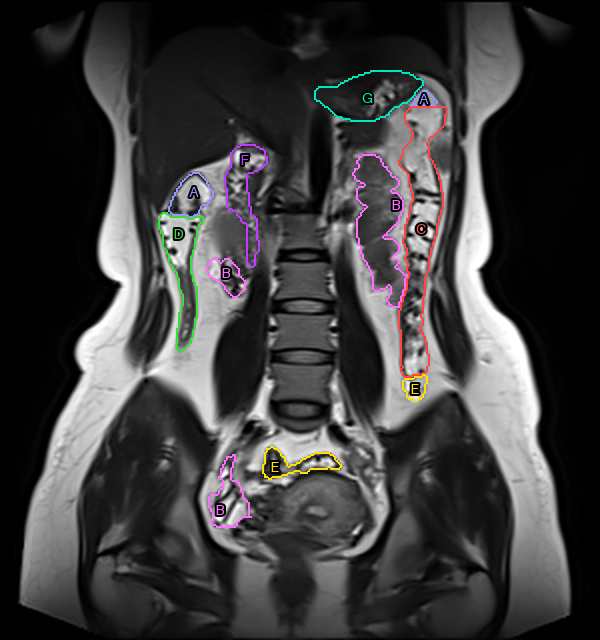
Bowel MRI (enterography), T2-weighted, coronal plane, with lettered outlines.
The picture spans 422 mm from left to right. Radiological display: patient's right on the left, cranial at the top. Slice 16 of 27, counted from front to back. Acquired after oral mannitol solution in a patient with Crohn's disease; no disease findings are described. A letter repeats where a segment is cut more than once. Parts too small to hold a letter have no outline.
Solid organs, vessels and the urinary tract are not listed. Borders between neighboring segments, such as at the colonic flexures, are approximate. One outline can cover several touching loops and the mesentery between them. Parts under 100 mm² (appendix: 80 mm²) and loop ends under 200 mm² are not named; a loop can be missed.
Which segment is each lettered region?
A: transverse colon
B: small intestine
C: descending colon
D: ascending colon
E: sigmoid colon
F: duodenum
G: stomach